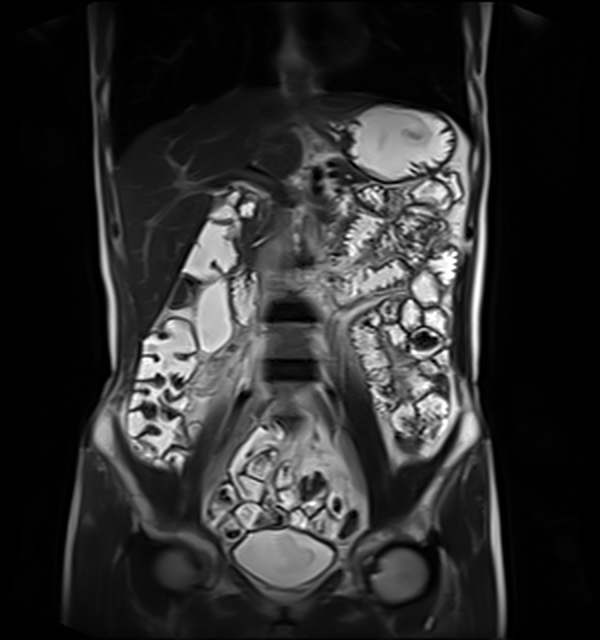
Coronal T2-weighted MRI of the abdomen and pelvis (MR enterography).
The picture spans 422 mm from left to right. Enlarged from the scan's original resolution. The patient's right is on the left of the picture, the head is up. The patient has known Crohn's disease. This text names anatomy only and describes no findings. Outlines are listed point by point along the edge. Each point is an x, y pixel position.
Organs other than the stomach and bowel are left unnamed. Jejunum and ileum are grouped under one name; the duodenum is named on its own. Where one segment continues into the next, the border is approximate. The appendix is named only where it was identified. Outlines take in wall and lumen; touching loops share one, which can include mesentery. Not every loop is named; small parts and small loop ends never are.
This slice shows the stomach to the left of the midline, the duodenum on both sides of the midline, the small intestine (jejunum and ileum) on both sides of the midline, the cecum to the right of the midline, the ascending colon to the right of the midline, the transverse colon to the right of the midline, the descending colon to the left of the midline and the sigmoid colon.
{"stomach": "outline (372, 104) (409, 106) (441, 114) (451, 124) (457, 138) (451, 159) (433, 173) (403, 183) (382, 183) (356, 169) (342, 153) (340, 142) (330, 128)", "duodenum": "outline (236, 260) (246, 268) (257, 270) (261, 276) (257, 311) (247, 325) (236, 323) (230, 311) (226, 280) (228, 270); outline (240, 188) (253, 190) (259, 196) (259, 211) (255, 219) (242, 221) (234, 211) (242, 195); outline (344, 188) (353, 192) (359, 209) (345, 226) (339, 249) (332, 253) (326, 249) (324, 236) (332, 219) (332, 202)", "small intestine (jejunum and ileum)": "outline (170, 448) (187, 448) (189, 450) (187, 463) (183, 469) (170, 471) (165, 467) (156, 467) (160, 465) (162, 454); outline (182, 392) (189, 394) (189, 397) (191, 398) (189, 407) (183, 412) (185, 423) (193, 424) (194, 422) (197, 422) (199, 424) (199, 427) (191, 432) (191, 435) (193, 436) (191, 447) (190, 436) (184, 427) (182, 418) (170, 407) (170, 398) (179, 396); outline (272, 422) (277, 422) (285, 432) (277, 444) (277, 463) (287, 462) (293, 470) (299, 499) (309, 502) (330, 490) (341, 496) (345, 507) (337, 539) (324, 539) (291, 527) (264, 527) (230, 543) (208, 525) (206, 512) (210, 498) (228, 477) (226, 468) (232, 454) (254, 426) (267, 426); outline (424, 182) (445, 184) (449, 188) (449, 197) (457, 202) (449, 210) (447, 221) (449, 241) (459, 250) (459, 267) (451, 299) (445, 302) (451, 352) (447, 423) (439, 433) (432, 431) (427, 437) (412, 441) (405, 435) (394, 439) (388, 418) (374, 409) (368, 393) (364, 370) (348, 337) (350, 320) (364, 306) (352, 303) (340, 289) (342, 276) (354, 265) (342, 253) (340, 242) (346, 226) (360, 209) (352, 190) (366, 184) (401, 190) (417, 188)", "cecum": "outline (168, 392) (171, 397) (165, 405) (181, 418) (189, 436) (189, 449) (170, 447) (161, 454) (159, 465) (152, 465) (144, 461) (128, 441) (128, 396) (159, 402)", "ascending colon": "outline (166, 318) (185, 322) (197, 334) (199, 369) (179, 395) (168, 391) (159, 401) (130, 397) (140, 340); outline (220, 202) (237, 204) (233, 210) (241, 224) (241, 239) (235, 244) (237, 259) (227, 273) (224, 271) (213, 281) (198, 285) (193, 303) (172, 309) (168, 307) (168, 300) (178, 281) (184, 258) (198, 230)", "transverse colon": "outline (220, 274) (225, 274) (233, 335) (219, 351) (204, 353) (200, 351) (198, 334) (186, 310) (194, 303) (198, 286) (213, 282)", "descending colon": "outline (452, 170) (459, 174) (461, 180) (463, 195) (459, 201) (454, 201) (450, 197) (450, 188) (436, 179) (440, 172)", "sigmoid colon": "outline (316, 470) (325, 476) (329, 487) (325, 493) (320, 493) (309, 501) (302, 501) (298, 495) (298, 482) (302, 476); outline (350, 510) (357, 510) (359, 525) (349, 537) (340, 539) (338, 530)"}